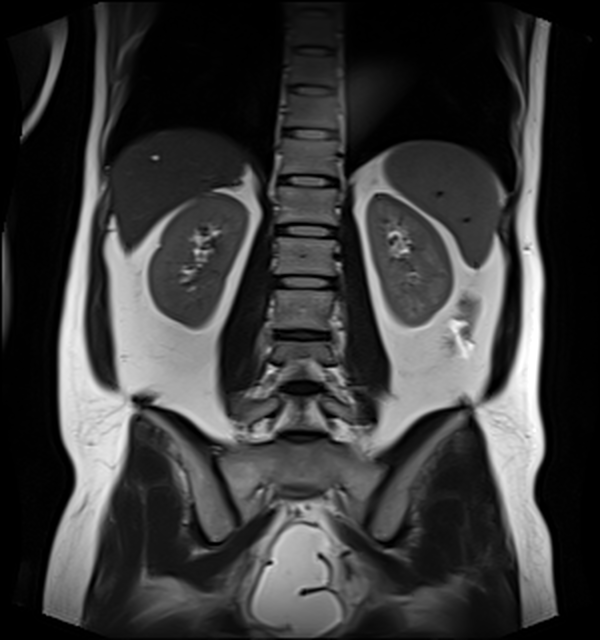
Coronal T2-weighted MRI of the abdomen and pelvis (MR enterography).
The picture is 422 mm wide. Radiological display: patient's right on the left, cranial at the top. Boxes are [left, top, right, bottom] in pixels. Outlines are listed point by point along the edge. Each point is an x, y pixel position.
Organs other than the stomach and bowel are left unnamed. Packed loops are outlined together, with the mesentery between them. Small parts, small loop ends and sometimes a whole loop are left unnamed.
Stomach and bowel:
- Descending colon: box [446, 290, 477, 361]
- Rectum: box [246, 522, 345, 639]